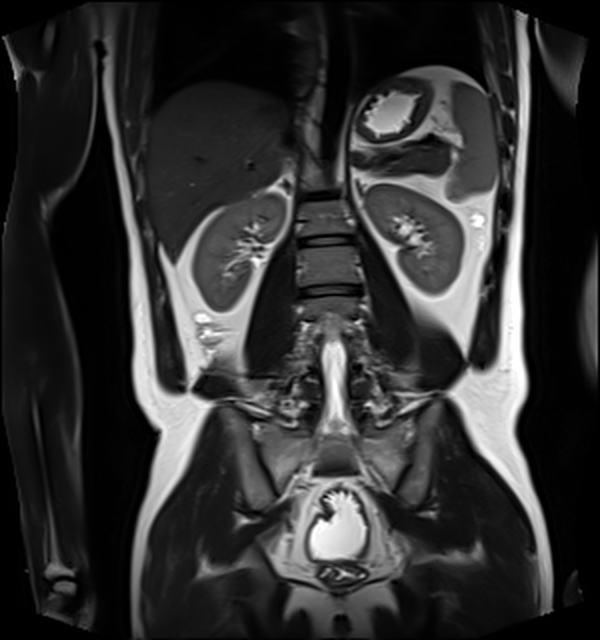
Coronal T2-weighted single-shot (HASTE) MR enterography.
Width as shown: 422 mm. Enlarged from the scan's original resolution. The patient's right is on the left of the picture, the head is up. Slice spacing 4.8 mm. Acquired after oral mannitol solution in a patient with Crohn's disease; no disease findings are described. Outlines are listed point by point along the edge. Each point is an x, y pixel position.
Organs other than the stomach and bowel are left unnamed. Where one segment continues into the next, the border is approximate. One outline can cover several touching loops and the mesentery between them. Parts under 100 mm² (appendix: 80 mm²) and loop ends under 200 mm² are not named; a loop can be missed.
Seen on this image: the stomach, the ascending colon on the right side, the sigmoid colon and the rectum.
The stomach is seen at outline 402,76 417,76 431,82 435,99 425,121 407,137 389,143 368,143 358,139 356,118 370,96.
Ascending colon: outline 194,310 205,310 213,323 223,330 225,337 215,345 202,345 196,339 198,324 192,319.
The sigmoid colon occupies outline 338,482 343,482 346,488 357,492 365,504 365,511 322,509 318,498 324,490.
The rectum is seen at outline 322,510 363,510 367,514 371,522 371,549 359,564 369,570 363,581 343,589 330,589 314,577 314,568 318,564 312,563 304,553 304,534 314,514.